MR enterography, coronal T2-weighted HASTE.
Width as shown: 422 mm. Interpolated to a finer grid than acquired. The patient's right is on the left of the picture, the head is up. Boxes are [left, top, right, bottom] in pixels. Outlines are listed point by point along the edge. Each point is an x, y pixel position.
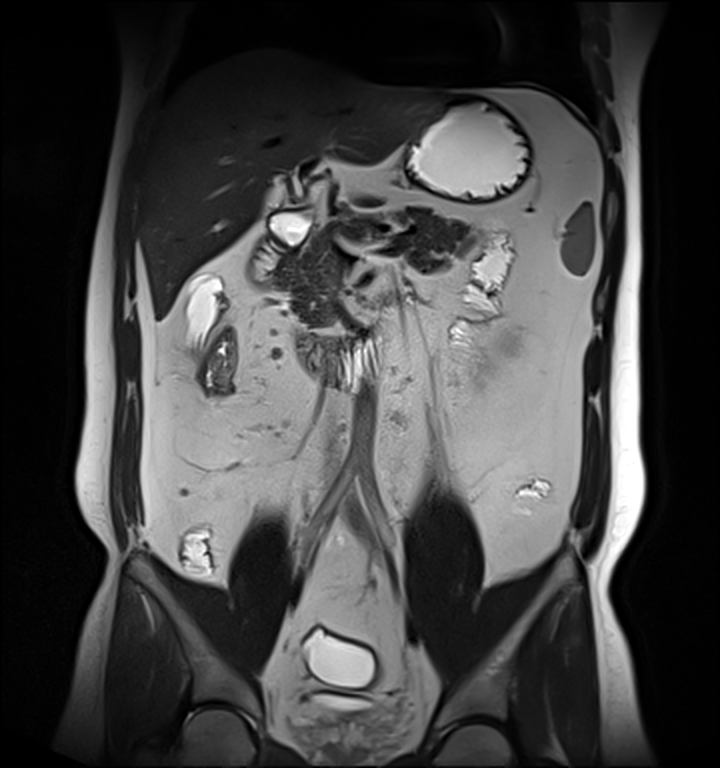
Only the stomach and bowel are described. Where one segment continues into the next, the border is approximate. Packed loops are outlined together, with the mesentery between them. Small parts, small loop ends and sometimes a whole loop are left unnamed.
Seen on this image: the stomach to the left of the midline, the duodenum, the small intestine to the right of the midline, the cecum to the right of the midline, the ascending colon to the right of the midline, the descending colon to the left of the midline and the sigmoid colon.
The stomach lies at box [400, 94, 533, 203].
Duodenum, 2 separate parts: outline 280,206 307,208 313,214 313,229 299,249 285,254 275,285 260,289 246,277 246,262 254,242 266,231 266,216; outline 382,304 391,308 383,363 375,379 367,375 363,378 363,393 359,397 346,397 302,369 294,351 294,336 298,332 318,336 337,332 367,338 378,323 378,308.
The small intestine occupies box [178, 524, 215, 577].
The cecum lies at box [194, 324, 239, 399].
The ascending colon lies at box [182, 272, 223, 349].
The descending colon appears in 2 parts: outline 496,230 509,234 515,250 511,271 497,294 499,313 489,320 487,329 469,351 458,353 448,345 446,332 458,308 464,305 460,292 468,281 470,262; box [512, 478, 551, 515].
The sigmoid colon is seen at box [300, 624, 383, 691].